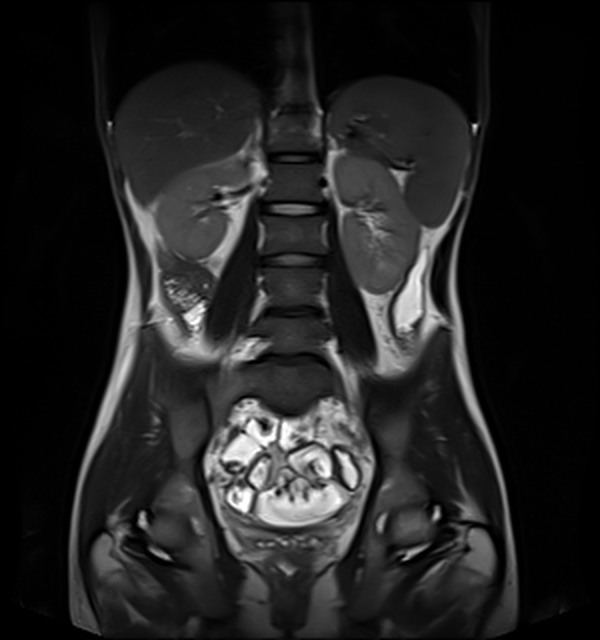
Bowel MRI (enterography), T2-weighted, coronal plane.
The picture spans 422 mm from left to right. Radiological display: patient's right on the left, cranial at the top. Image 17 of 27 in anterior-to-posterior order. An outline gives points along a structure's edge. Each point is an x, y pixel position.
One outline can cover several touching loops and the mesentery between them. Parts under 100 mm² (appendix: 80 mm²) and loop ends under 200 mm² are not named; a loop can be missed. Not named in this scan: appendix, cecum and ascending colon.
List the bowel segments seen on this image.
This slice shows the jejunum/ileum on both sides of the midline, the descending colon on the patient's left, the sigmoid colon on the patient's left and the rectum.
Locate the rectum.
Outline 276,556 291,558 305,570 303,575 293,581 284,581 272,571 272,560.
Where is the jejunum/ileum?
Outline 158,250 171,252 190,266 207,270 215,278 215,291 207,302 201,331 195,335 182,335 176,318 164,303 160,291 162,274 154,261; outline 246,400 257,400 266,414 299,420 313,430 320,444 329,448 327,451 333,462 331,479 339,482 347,492 345,505 338,507 329,519 311,527 272,527 226,503 216,483 214,456 234,433 242,415 240,408, minus the area inside outline 274,444 285,456 285,465 275,473 272,471 272,456 268,453 268,448.
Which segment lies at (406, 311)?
Descending colon.
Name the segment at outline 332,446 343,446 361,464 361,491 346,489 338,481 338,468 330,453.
Sigmoid colon.